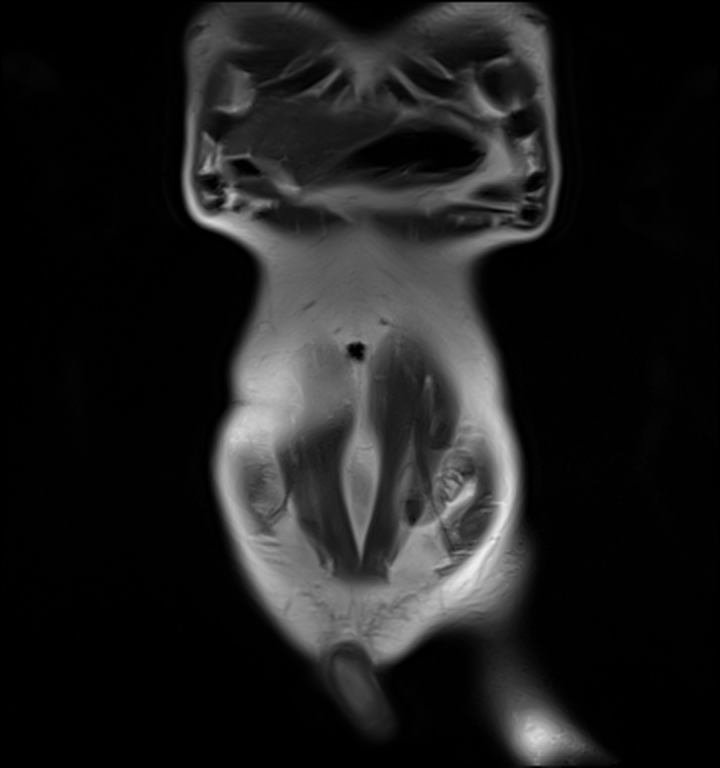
Magnetic resonance enterography at 3 T, coronal T2 HASTE.
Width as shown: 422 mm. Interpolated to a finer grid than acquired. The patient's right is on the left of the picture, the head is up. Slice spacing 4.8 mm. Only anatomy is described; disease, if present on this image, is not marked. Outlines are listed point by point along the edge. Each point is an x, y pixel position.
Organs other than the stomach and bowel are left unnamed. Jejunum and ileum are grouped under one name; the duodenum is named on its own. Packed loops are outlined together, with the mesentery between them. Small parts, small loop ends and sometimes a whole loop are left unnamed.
The slice passes through the stomach on both sides of the midline.
The stomach is seen at outline 438,106 459,112 461,117 455,119 485,142 483,159 471,171 453,179 395,189 361,183 300,187 282,167 288,154 331,150 400,116 423,114.